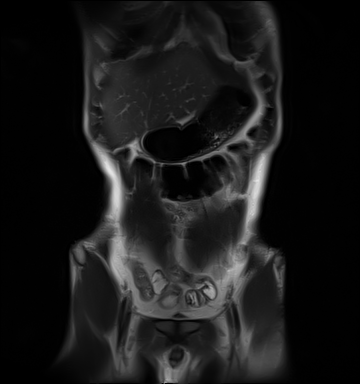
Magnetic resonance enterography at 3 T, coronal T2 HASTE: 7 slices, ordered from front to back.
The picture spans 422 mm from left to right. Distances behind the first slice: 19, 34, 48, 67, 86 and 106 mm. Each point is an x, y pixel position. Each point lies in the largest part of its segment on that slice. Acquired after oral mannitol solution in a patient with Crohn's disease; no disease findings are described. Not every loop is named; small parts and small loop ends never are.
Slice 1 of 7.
Stomach (232, 104), small intestine (211, 291), transverse colon (196, 179).
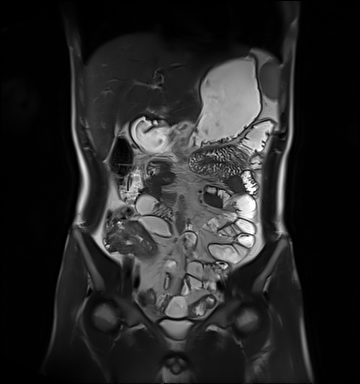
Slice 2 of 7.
Stomach (231, 101), small intestine (251, 203), cecum (109, 229), ascending colon (125, 212), transverse colon (130, 179), sigmoid colon (231, 254).
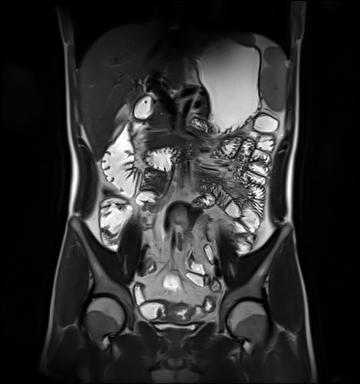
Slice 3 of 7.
Stomach (229, 71), duodenum (165, 159), small intestine (268, 143), cecum (111, 240), ascending colon (114, 211), transverse colon (118, 162), sigmoid colon (192, 213).
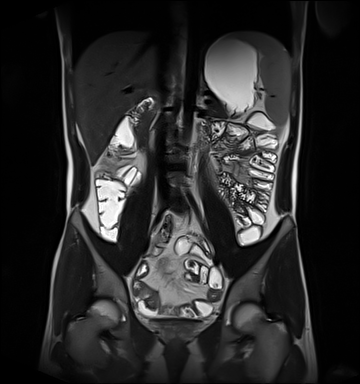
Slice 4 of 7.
Stomach (230, 69), duodenum (148, 103), small intestine (254, 214), cecum (111, 235), ascending colon (111, 193), transverse colon (122, 145), sigmoid colon (183, 245).
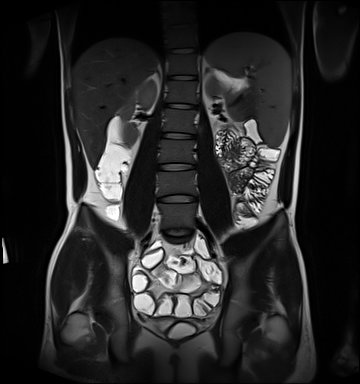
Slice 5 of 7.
Stomach (235, 84), small intestine (136, 282), ascending colon (113, 164), descending colon (251, 131), sigmoid colon (153, 262), rectum (175, 328).
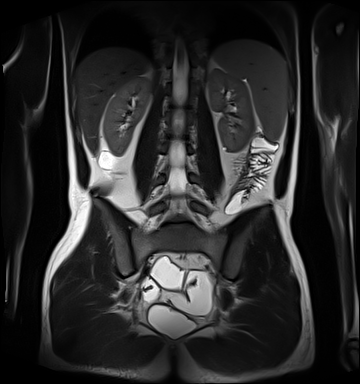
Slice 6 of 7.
Small intestine (257, 167), ascending colon (106, 161), descending colon (259, 143), sigmoid colon (169, 275), rectum (168, 317).
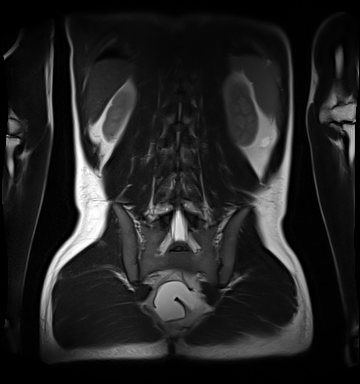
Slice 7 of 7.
Sigmoid colon (191, 300), rectum (168, 305).
Course from stomach to rectum: stomach (slices 1, 2, 3, 4 and 5); duodenum (slices 3 and 4); small intestine (slices 1, 2, 3, 4, 5 and 6); cecum (slices 2, 3 and 4); ascending colon (slices 2, 3, 4, 5 and 6); transverse colon (slices 1, 2, 3 and 4); descending colon (slices 5 and 6); sigmoid colon (slices 2, 3, 4, 5, 6 and 7); rectum (slices 5, 6 and 7).